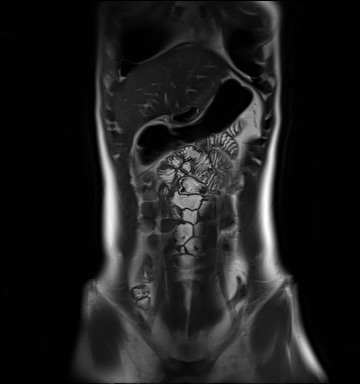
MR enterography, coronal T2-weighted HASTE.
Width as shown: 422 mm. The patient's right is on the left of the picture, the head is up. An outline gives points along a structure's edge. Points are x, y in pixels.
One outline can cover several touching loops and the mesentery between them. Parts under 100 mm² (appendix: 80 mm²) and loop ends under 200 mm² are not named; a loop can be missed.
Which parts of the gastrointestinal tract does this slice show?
The slice passes through the stomach, the small intestine (jejunum and ileum) on both sides of the midline, the transverse colon on both sides of the midline and the sigmoid colon to the left of the midline.
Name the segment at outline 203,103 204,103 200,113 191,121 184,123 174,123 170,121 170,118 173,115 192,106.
Stomach.
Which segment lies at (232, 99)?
Transverse colon.
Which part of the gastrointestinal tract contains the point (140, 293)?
Small intestine (jejunum and ileum).
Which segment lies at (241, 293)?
Sigmoid colon.